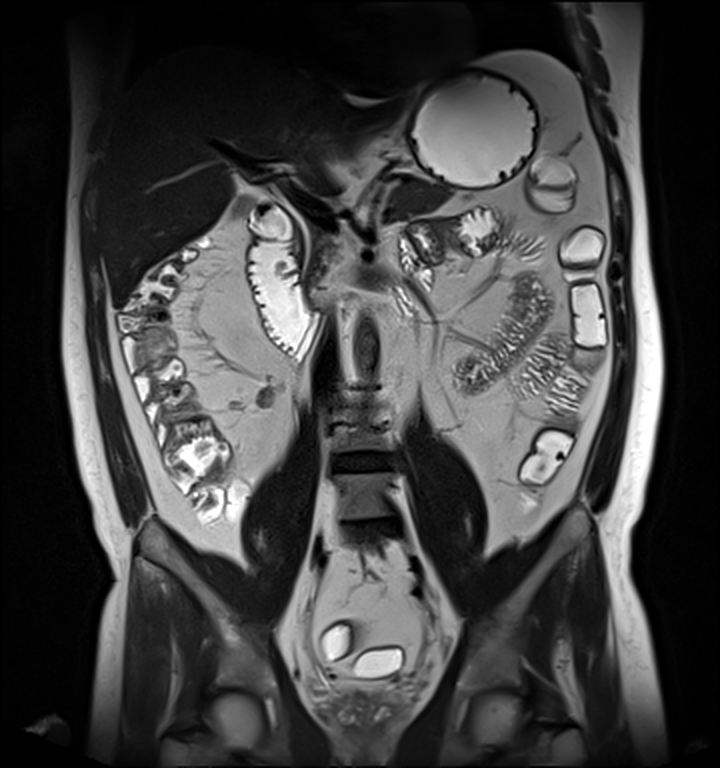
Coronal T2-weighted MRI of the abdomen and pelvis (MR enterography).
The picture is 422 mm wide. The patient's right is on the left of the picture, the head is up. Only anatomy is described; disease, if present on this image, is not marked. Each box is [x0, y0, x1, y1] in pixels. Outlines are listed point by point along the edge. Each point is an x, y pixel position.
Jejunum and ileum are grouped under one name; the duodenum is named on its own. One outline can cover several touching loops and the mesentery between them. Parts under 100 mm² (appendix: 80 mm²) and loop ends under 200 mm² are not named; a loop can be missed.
Seen on this image: the stomach on the left side, the duodenum on both sides, the small intestine on both sides, the cecum on the right side, the ascending colon on the right side, the transverse colon on the right side, the descending colon on the left side and the sigmoid colon.
{"stomach": "box [406, 66, 539, 191]", "duodenum": "box [244, 202, 325, 361]; box [392, 220, 433, 321]", "small intestine": "box [186, 480, 249, 523]; box [422, 206, 543, 267]; outline 524,268 533,268 549,290 553,315 547,327 565,334 571,342 571,363 589,380 575,413 567,417 552,415 539,397 524,399 516,395 507,379 473,395 464,393 454,379 456,362 492,335 508,305 512,278", "cecum": "outline 204,418 213,420 219,433 233,448 233,463 227,478 231,483 228,485 226,481 221,487 196,483 184,495 166,473 158,446 185,440 188,428", "ascending colon": "outline 152,268 168,276 185,272 181,291 169,308 169,325 177,338 175,353 185,364 185,377 195,386 201,413 209,416 194,421 187,428 185,439 163,445 156,443 134,395 114,321 118,308", "transverse colon": "outline 186,240 193,240 194,244 205,242 197,265 181,275 168,275 157,267 154,269 160,258 179,250", "descending colon": "box [516, 416, 579, 487]; box [524, 152, 577, 215]; box [556, 224, 609, 375]", "sigmoid colon": "box [318, 620, 363, 661]; box [350, 644, 405, 681]"}